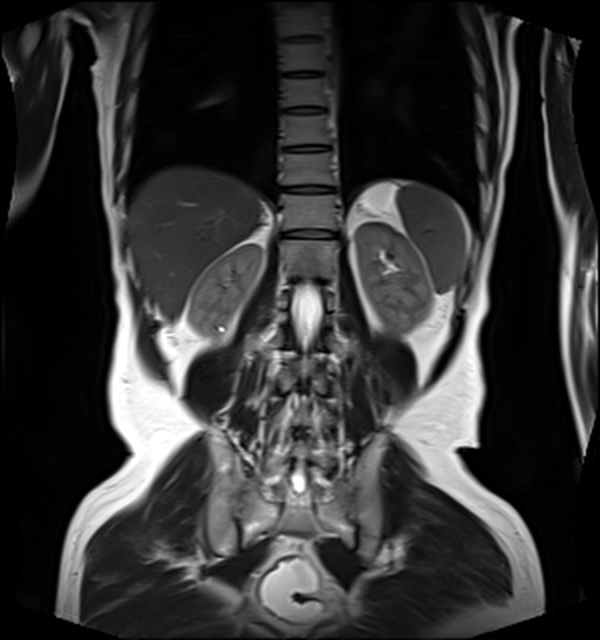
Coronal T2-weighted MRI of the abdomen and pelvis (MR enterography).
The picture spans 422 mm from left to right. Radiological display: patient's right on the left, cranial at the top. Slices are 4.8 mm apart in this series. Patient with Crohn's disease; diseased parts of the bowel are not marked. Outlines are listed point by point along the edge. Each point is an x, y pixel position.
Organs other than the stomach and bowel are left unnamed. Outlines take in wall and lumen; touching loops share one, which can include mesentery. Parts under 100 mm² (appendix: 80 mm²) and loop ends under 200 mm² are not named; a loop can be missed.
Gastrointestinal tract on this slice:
- Stomach: outline 378,180 393,180 399,184 395,194 395,215 368,215 356,205 356,196
- Rectum: outline 290,554 307,556 321,574 317,597 323,602 325,611 313,623 298,625 282,621 268,613 256,599 258,578 278,558